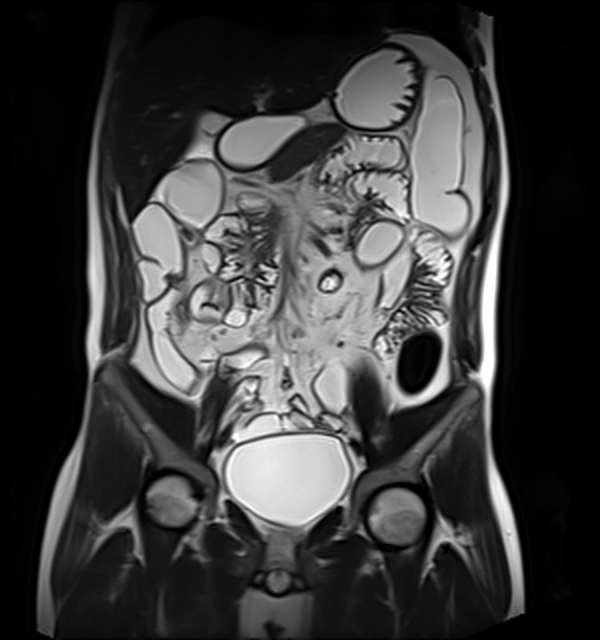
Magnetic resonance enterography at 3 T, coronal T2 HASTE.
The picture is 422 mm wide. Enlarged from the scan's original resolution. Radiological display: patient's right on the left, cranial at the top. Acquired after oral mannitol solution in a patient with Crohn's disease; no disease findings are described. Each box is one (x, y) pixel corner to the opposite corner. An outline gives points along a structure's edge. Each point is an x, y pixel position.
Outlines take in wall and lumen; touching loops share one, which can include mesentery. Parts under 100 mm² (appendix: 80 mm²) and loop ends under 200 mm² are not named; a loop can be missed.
The stomach appears in 2 parts: box (212, 112) to (311, 173); box (330, 42) to (425, 131).
The small bowel appears in 3 parts: outline 236,176 271,190 277,200 275,209 281,210 281,225 275,242 277,279 269,290 267,305 251,314 245,324 249,327 228,325 225,321 216,321 210,327 193,315 182,325 176,311 171,320 173,339 179,351 196,364 242,346 263,346 269,350 267,357 242,371 241,375 245,378 255,374 259,386 257,391 267,411 276,414 291,412 292,400 299,396 309,411 313,410 312,418 322,410 328,416 347,416 345,425 331,435 315,431 278,431 234,443 227,435 216,435 233,385 230,387 214,369 203,378 199,391 190,395 172,389 154,367 148,349 150,342 146,337 146,310 170,284 177,284 187,298 192,286 208,277 202,246 188,247 182,237 182,228 187,224 196,230 209,230 224,207 226,180; box (280, 356) to (295, 391); outline 360,130 393,132 405,142 409,150 409,167 403,173 409,176 409,213 418,224 439,232 455,258 445,280 447,289 441,294 441,301 447,308 447,319 433,331 406,331 391,371 382,369 370,344 392,300 408,282 413,284 416,279 414,254 408,251 406,243 406,228 393,219 374,219 355,238 353,245 348,245 348,216 358,202 344,197 343,191 320,197 318,188 312,185 314,170 326,154 340,140 351,138, minus the area inside outline 368,170 395,170 395,171 368,171.
The cecum is seen at outline 138,254 148,262 159,264 167,270 167,287 147,307 143,299 138,299 142,283 136,267.
The ascending colon is seen at outline 202,140 211,144 213,161 225,176 223,207 209,229 183,224 181,237 187,244 187,271 181,279 170,279 163,265 148,261 136,251 128,230 132,218 148,201 154,188.
The transverse colon is seen at outline 438,72 449,74 457,82 461,97 436,101 418,115 426,80.
The descending colon lies at box (410, 98) to (471, 241).
The sigmoid colon lies in 4 separate regions: box (310, 360) to (351, 415); outline 338,266 345,272 345,281 341,289 326,303 330,296 318,289 318,276 320,272 328,268 335,270; outline 374,220 393,220 401,224 405,228 407,251 413,254 413,277 391,300 389,309 374,309 378,272 362,275 356,269 350,251 354,249 358,236; box (392, 330) to (443, 399).